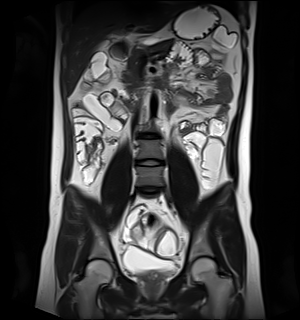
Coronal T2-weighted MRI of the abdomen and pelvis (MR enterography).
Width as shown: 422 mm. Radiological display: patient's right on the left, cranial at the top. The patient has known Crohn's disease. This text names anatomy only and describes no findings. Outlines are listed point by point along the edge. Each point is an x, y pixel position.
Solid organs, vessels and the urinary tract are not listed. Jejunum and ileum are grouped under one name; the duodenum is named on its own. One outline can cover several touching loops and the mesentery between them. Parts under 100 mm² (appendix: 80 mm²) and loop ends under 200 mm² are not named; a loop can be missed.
Seen on this image: the stomach on the left side, the duodenum, the small intestine on both sides, the cecum on the right side, the ascending colon on the right side, the transverse colon on both sides, the descending colon on the left side and the sigmoid colon.
Stomach: outline 197,5 206,5 216,9 220,15 219,24 206,37 201,39 186,40 177,37 171,28 172,22 179,13.
Duodenum, 3 separate parts: outline 117,41 124,41 128,47 128,57 125,61 115,60 108,53 108,48; outline 136,90 144,90 144,94 141,100 142,102 136,110 130,111 126,106 127,100 129,98 128,92 129,93; outline 167,56 173,61 168,71 168,77 172,87 171,96 165,104 162,102 161,91 158,87 157,80 166,72 165,58.
The small intestine lies in 4 separate regions: outline 113,88 124,89 125,92 128,94 128,98 122,101 125,103 120,99 117,100 128,113 128,118 124,122 122,128 117,132 104,126 103,123 83,105 81,100 82,97 87,93 93,93 96,96 98,96 102,92 109,91; outline 95,137 102,138 102,144 104,146 101,153 102,161 94,180 90,184 87,185 83,181 81,165 85,165 89,161 89,158 91,156 92,143; outline 139,203 145,203 147,205 147,208 138,216 137,220 129,228 129,235 131,240 125,242 122,238 122,235 124,230 124,224 126,222 126,215 132,207; outline 175,40 181,40 193,48 199,47 204,49 209,54 211,59 221,65 231,78 232,98 228,104 229,108 227,111 226,129 220,136 209,135 204,144 200,148 199,155 196,159 191,159 188,156 179,133 178,124 183,120 187,120 191,123 202,122 205,119 213,117 219,106 215,104 192,107 181,101 177,105 177,109 170,116 169,120 164,112 164,106 170,100 172,96 172,88 175,85 181,85 187,91 192,93 196,92 204,99 206,99 211,96 207,94 208,90 214,90 216,93 218,91 217,84 215,80 197,79 195,76 200,71 200,69 191,64 182,70 177,65 168,55.
The cecum is seen at outline 87,138 90,138 92,140 90,156 85,164 79,164 76,157 75,143 78,140 84,140.
Ascending colon, 2 separate parts: outline 77,100 80,100 82,105 102,123 104,128 100,136 95,136 92,139 87,137 84,139 81,138 75,140 71,103; outline 92,62 101,62 105,66 108,66 111,70 111,79 101,90 88,90 85,94 80,95 78,84 82,80 86,67.
The transverse colon lies in 2 separate regions: outline 98,51 102,51 106,54 108,65 105,65 101,61 90,62 92,55; outline 221,24 223,24 230,32 234,31 237,33 236,43 225,53 226,59 223,63 214,60 209,53 212,33.
The descending colon occupies outline 209,136 221,138 224,144 222,164 218,178 203,176 200,172 202,169 200,165 202,160 201,151.
The sigmoid colon appears in 2 parts: outline 147,212 154,213 159,216 160,222 156,230 163,226 167,226 176,233 178,244 177,253 175,255 170,257 161,257 154,252 141,248 131,236 130,228, minus the area inside outline 144,228 148,229 150,232 155,230 153,235 147,239 144,234; outline 202,176 214,179 219,178 212,188 205,189 201,184.